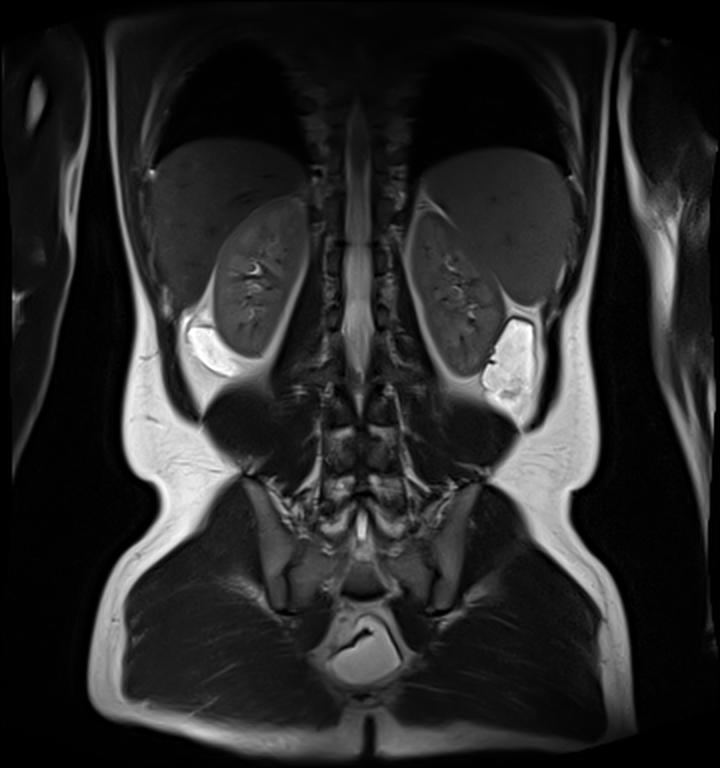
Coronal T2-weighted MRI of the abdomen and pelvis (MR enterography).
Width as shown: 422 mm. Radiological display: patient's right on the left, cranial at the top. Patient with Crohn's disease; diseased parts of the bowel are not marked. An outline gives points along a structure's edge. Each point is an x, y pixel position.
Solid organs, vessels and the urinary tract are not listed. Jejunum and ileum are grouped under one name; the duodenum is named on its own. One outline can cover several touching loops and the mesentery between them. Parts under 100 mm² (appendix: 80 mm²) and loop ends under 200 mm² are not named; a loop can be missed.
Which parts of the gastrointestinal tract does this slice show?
Seen on this image: the ascending colon to the right of the midline, the descending colon to the left of the midline and the rectum.
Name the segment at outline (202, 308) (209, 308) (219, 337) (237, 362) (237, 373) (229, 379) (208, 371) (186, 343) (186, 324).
Ascending colon.
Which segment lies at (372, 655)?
Rectum.
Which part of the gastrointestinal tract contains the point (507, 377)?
Descending colon.